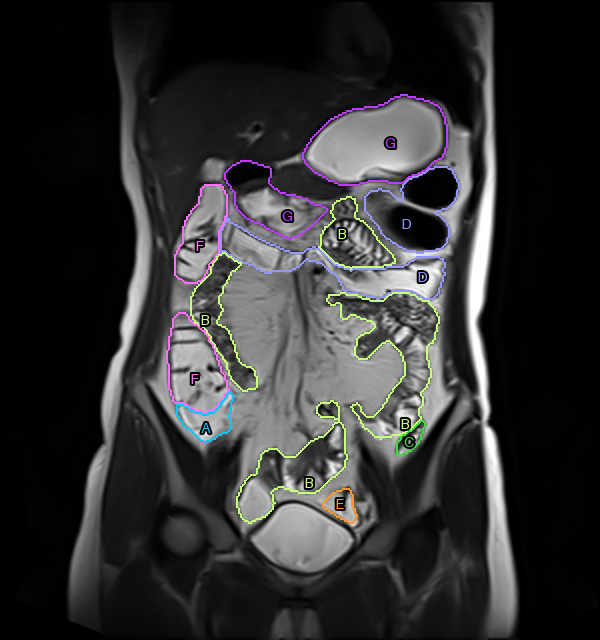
Magnetic resonance enterography at 3 T, coronal T2 HASTE, with regions outlined and lettered.
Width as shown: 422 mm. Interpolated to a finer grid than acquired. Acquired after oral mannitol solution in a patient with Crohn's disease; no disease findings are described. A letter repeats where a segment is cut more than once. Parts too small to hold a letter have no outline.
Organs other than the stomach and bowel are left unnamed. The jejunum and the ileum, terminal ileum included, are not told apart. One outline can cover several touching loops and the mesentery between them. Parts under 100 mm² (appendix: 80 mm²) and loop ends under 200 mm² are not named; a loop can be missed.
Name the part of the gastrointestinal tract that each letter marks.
A: cecum
B: small intestine
C: descending colon
D: transverse colon
E: sigmoid colon
F: ascending colon
G: stomach